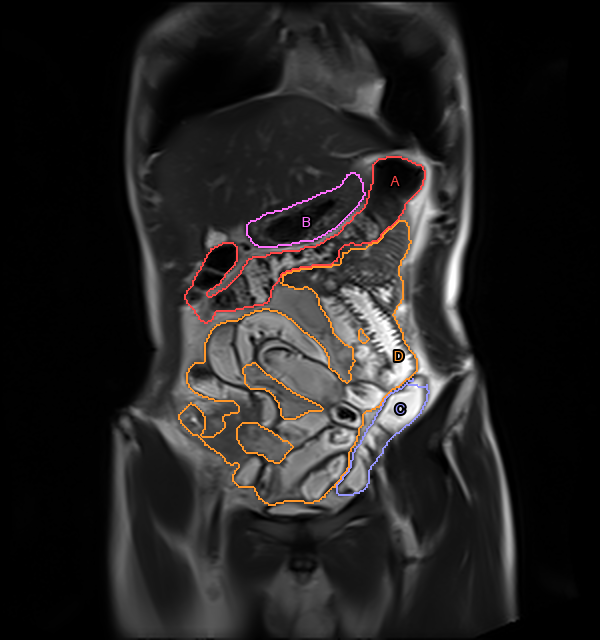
MR enterography, coronal T2-weighted HASTE, with lettered outlines.
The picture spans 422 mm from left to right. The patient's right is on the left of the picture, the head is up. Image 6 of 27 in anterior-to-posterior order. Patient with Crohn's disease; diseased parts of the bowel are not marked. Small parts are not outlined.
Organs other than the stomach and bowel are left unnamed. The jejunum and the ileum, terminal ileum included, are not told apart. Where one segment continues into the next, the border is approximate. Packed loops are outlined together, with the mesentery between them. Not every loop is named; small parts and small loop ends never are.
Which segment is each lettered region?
A: transverse colon
B: stomach
C: sigmoid colon
D: small intestine